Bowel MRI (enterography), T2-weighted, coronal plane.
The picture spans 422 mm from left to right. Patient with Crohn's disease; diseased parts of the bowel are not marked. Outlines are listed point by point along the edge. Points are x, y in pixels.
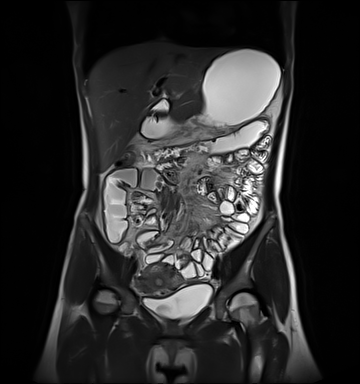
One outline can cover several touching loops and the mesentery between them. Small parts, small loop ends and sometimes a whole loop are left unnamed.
The stomach appears in 2 parts: outline (148, 112) (170, 116) (176, 125) (175, 132) (171, 136) (158, 140) (150, 141) (144, 138) (139, 133) (139, 125); outline (243, 47) (265, 51) (272, 55) (280, 65) (282, 71) (280, 84) (273, 99) (257, 117) (238, 125) (217, 129) (200, 124) (197, 117) (204, 107) (201, 84) (206, 68) (216, 56) (229, 50).
Duodenum: outline (161, 98) (166, 98) (170, 102) (171, 106) (168, 113) (149, 111) (149, 107).
The small bowel lies in 3 separate regions: outline (134, 191) (138, 191) (137, 194) (149, 196) (152, 199) (153, 205) (157, 209) (158, 213) (163, 211) (171, 200) (173, 202) (173, 209) (171, 213) (172, 219) (166, 231) (159, 233) (156, 226) (145, 224) (137, 226) (128, 216) (127, 206) (131, 194); outline (266, 134) (268, 134) (271, 139) (264, 166) (263, 180) (258, 187) (259, 208) (257, 214) (250, 218) (248, 222) (249, 228) (244, 237) (236, 245) (218, 255) (214, 259) (211, 270) (203, 277) (185, 279) (170, 265) (165, 265) (160, 262) (147, 265) (144, 258) (151, 244) (155, 245) (167, 239) (172, 239) (174, 241) (173, 245) (165, 252) (180, 254) (183, 252) (178, 246) (184, 236) (197, 230) (196, 235) (200, 237) (212, 226) (222, 223) (220, 213) (211, 207) (213, 203) (196, 192) (196, 182) (203, 176) (208, 176) (213, 184) (220, 188) (225, 185) (234, 184) (235, 173) (231, 168) (231, 165) (222, 165) (213, 172) (210, 172) (205, 163) (208, 155) (223, 156) (242, 149) (250, 149); outline (185, 152) (189, 152) (186, 158) (186, 164) (177, 171) (176, 185) (169, 182) (161, 171) (152, 167) (155, 164) (177, 159).
Transverse colon: outline (261, 116) (269, 119) (270, 128) (267, 133) (250, 147) (240, 148) (224, 154) (198, 153) (195, 150) (185, 151) (177, 158) (155, 163) (150, 166) (146, 165) (139, 152) (134, 164) (117, 166) (115, 163) (122, 150) (125, 149) (129, 143) (133, 142) (140, 152) (149, 153) (157, 148) (162, 148) (165, 146) (176, 146) (179, 144) (203, 141) (224, 135).
The sigmoid colon lies in 2 separate regions: outline (119, 166) (132, 166) (140, 172) (146, 167) (151, 167) (161, 172) (169, 183) (175, 185) (176, 190) (171, 191) (169, 187) (165, 186) (161, 192) (153, 193) (147, 189) (141, 189) (139, 185) (135, 188) (125, 185) (125, 217) (129, 221) (129, 225) (127, 233) (121, 241) (118, 244) (113, 244) (107, 239) (104, 231) (101, 191) (107, 173); outline (151, 229) (157, 229) (159, 234) (153, 240) (145, 242) (148, 245) (148, 248) (144, 253) (140, 245) (135, 242) (135, 234) (138, 231).